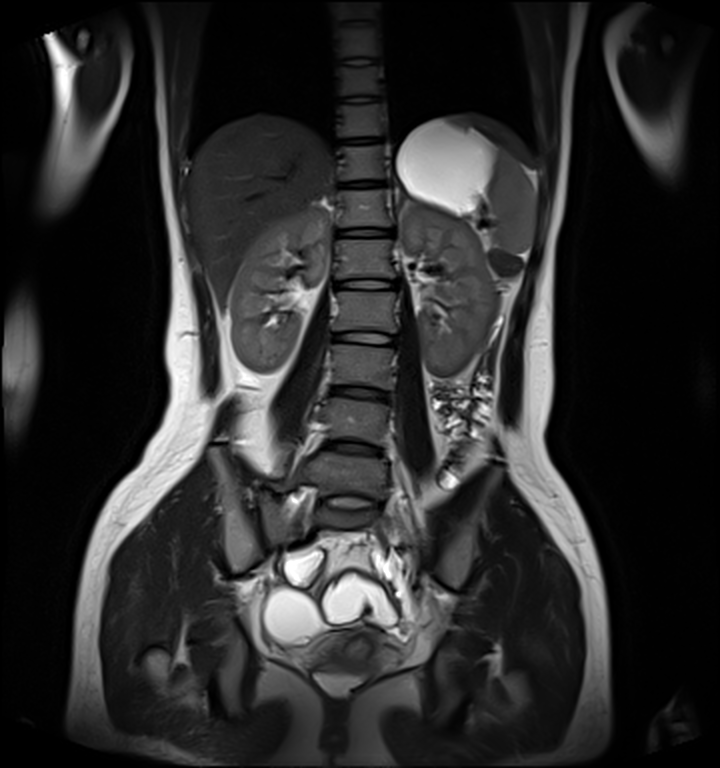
Bowel MRI (enterography), T2-weighted, coronal plane.
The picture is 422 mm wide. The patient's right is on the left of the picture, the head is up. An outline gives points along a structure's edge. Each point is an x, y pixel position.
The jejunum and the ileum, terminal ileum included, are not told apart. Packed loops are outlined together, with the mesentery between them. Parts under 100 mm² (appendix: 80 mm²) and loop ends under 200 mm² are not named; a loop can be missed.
The slice passes through the stomach to the left of the midline, the small bowel to the left of the midline, the ascending colon to the right of the midline, the descending colon to the left of the midline, the sigmoid colon on both sides of the midline and the rectum.
The stomach lies at outline 428,116 443,116 460,126 489,132 497,144 497,177 489,184 491,203 478,207 479,213 473,219 460,221 431,205 418,203 396,181 394,150 406,132.
The small bowel occupies outline 458,380 465,382 469,390 471,411 465,437 450,443 444,431 444,420 430,401 428,384 441,382 455,386.
Ascending colon: outline 236,360 259,382 259,403 255,407 244,407 242,396 236,391.
The descending colon is seen at outline 498,316 503,316 503,327 497,340 493,368 493,409 485,424 483,441 471,450 461,464 461,471 456,473 453,467 444,467 446,452 459,446 466,437 468,418 474,409 470,382 492,335 494,328 490,324.
Sigmoid colon, 3 separate parts: outline 314,546 329,550 323,573 309,589 288,585 280,575 280,556 290,550 307,550; outline 372,536 377,538 382,552 386,546 397,548 407,564 407,577 413,586 415,600 415,623 404,619 398,598 386,585 385,589 393,599 384,597 372,603 353,623 324,625 318,609 318,596 334,576 339,576 344,568 357,568 376,580 380,579 370,559; outline 440,466 457,474 459,476 459,485 456,485 453,489 438,487 436,485 436,474.
The rectum lies in 2 separate regions: outline 330,662 363,664 371,670 369,681 358,687 349,699 328,697 312,681 312,672; outline 384,598 395,602 399,619 397,625 380,631 364,621 364,614 372,604.